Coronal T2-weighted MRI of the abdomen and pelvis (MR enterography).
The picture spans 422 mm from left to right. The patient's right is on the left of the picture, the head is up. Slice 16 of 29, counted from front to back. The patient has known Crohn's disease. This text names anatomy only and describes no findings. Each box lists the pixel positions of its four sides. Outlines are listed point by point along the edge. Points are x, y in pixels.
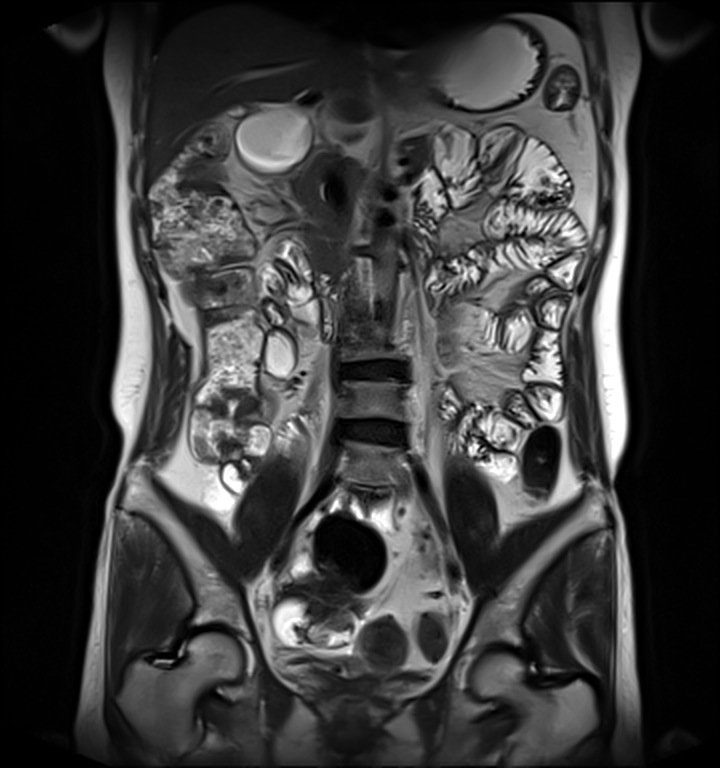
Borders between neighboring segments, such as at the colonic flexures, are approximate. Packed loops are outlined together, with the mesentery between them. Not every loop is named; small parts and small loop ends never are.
Stomach: box left=432, top=18, right=549, bottom=115.
Duodenum, 3 separate parts: box left=234, top=104, right=313, bottom=179; box left=316, top=276, right=343, bottom=343; outline (414, 196) (436, 206) (451, 206) (439, 220) (429, 249) (414, 233).
The small intestine lies in 5 separate regions: outline (294, 416) (305, 418) (303, 435) (285, 445) (274, 445) (260, 457) (241, 495) (226, 493) (220, 485) (218, 464) (240, 453) (244, 438) (256, 424) (267, 422) (277, 432) (288, 418); box left=256, top=236, right=317, bottom=379; box left=272, top=598, right=359, bottom=651; outline (356, 492) (363, 494) (374, 506) (376, 502) (389, 502) (393, 518) (391, 529) (380, 531) (369, 521) (358, 519) (351, 511) (337, 515) (326, 513) (326, 502); outline (444, 124) (461, 126) (476, 136) (511, 124) (524, 136) (543, 142) (573, 180) (571, 207) (587, 230) (587, 251) (561, 334) (565, 358) (563, 417) (559, 421) (544, 421) (527, 432) (517, 450) (519, 471) (507, 483) (482, 473) (463, 453) (452, 451) (452, 426) (438, 413) (442, 390) (448, 384) (464, 400) (481, 400) (494, 406) (508, 390) (524, 387) (520, 379) (524, 354) (490, 347) (484, 334) (461, 317) (455, 330) (455, 363) (447, 369) (438, 365) (442, 342) (436, 337) (438, 312) (430, 307) (424, 289) (426, 270) (434, 252) (444, 256) (461, 254) (484, 239) (479, 213) (450, 213) (438, 225) (452, 206) (436, 205) (412, 195) (416, 174) (422, 162) (432, 155) (428, 138), minus the area inside outline (516, 270) (527, 272) (529, 275) (513, 286) (507, 301) (499, 311) (492, 311) (477, 297) (470, 297) (478, 290) (485, 290) (494, 280).
Cecum, 2 separate parts: outline (190, 416) (199, 418) (204, 424) (211, 422) (222, 436) (231, 438) (239, 447) (233, 453) (226, 453) (219, 463) (200, 461) (190, 447); outline (216, 470) (223, 491) (241, 496) (227, 511) (212, 509) (206, 503) (206, 488) (216, 477).
The ascending colon lies in 2 separate regions: box left=148, top=124, right=257, bottom=277; outline (242, 266) (251, 270) (249, 281) (241, 285) (263, 336) (257, 356) (261, 362) (259, 391) (273, 404) (273, 417) (256, 423) (238, 445) (231, 437) (222, 435) (211, 421) (204, 423) (190, 415) (202, 346) (196, 308) (184, 297) (182, 286) (194, 278).
The descending colon lies in 2 separate regions: box left=520, top=426, right=559, bottom=465; box left=542, top=64, right=581, bottom=113.
The sigmoid colon appears in 4 parts: box left=312, top=514, right=387, bottom=591; box left=360, top=620, right=407, bottom=671; box left=420, top=612, right=447, bottom=663; box left=520, top=458, right=557, bottom=495.